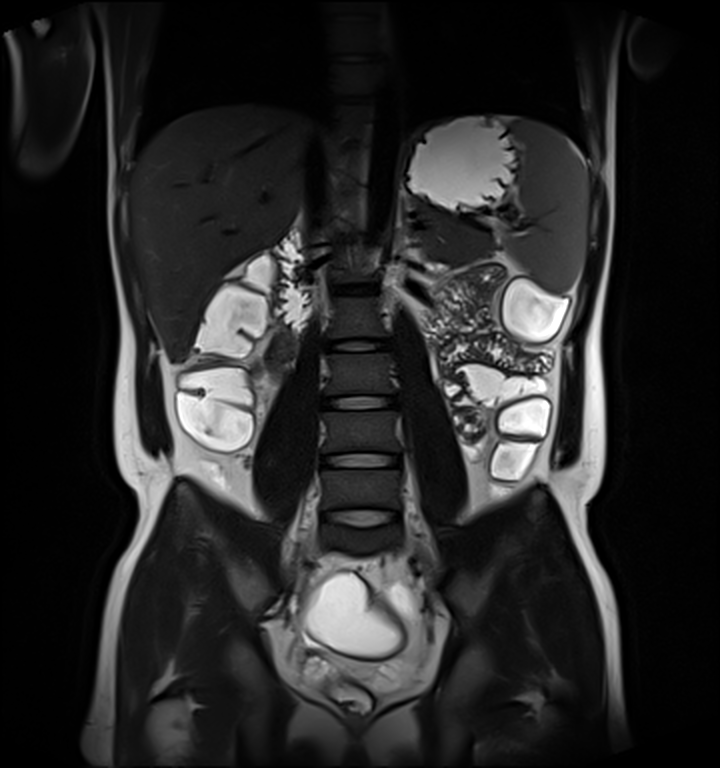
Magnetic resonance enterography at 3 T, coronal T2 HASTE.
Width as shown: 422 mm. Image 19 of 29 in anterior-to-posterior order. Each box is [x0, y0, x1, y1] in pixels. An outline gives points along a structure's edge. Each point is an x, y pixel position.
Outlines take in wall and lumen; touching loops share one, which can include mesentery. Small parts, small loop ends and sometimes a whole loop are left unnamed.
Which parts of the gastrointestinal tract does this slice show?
The slice passes through the stomach on the left side, the duodenum on the right side, the small bowel on the left side, the ascending colon on the right side, the descending colon on the left side, the sigmoid colon and the rectum.
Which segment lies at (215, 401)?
Ascending colon.
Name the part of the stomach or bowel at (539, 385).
Small bowel.
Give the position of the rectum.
Box [324, 676, 377, 717]; outline 364,584 373,588 407,630 405,649 387,661 356,661 330,649 338,637 336,624 342,608 364,589.
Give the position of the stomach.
Box [404, 112, 521, 213].